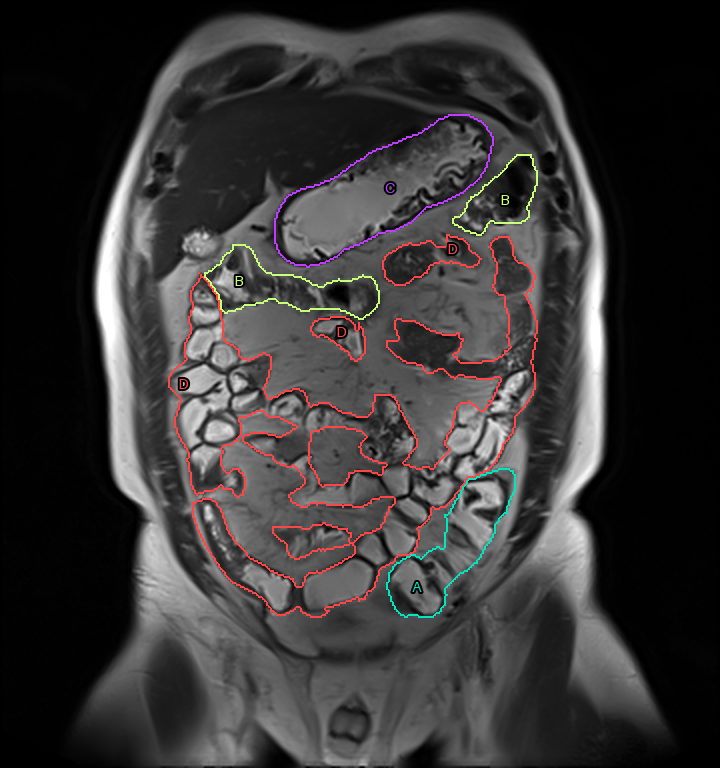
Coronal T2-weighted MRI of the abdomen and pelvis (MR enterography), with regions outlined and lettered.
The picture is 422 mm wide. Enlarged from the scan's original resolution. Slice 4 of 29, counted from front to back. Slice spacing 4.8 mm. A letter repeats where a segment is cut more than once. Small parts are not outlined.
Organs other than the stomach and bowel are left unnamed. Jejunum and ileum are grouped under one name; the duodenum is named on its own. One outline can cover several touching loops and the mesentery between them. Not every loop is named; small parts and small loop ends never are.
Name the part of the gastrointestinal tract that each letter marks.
A: sigmoid colon
B: transverse colon
C: stomach
D: small bowel